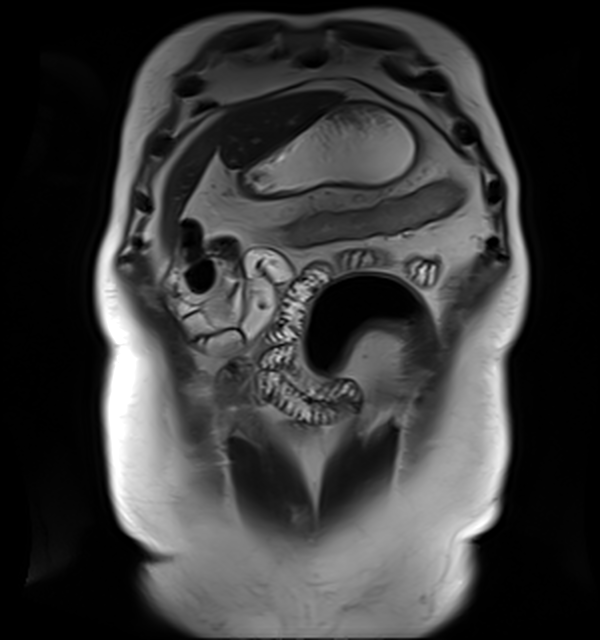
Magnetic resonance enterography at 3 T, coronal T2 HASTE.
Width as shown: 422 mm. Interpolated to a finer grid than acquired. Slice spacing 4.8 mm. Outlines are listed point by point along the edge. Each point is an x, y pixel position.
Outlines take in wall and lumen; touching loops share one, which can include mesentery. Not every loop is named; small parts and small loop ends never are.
The stomach occupies outline 354,100 387,106 415,126 421,136 421,157 409,175 377,189 326,185 279,199 252,199 240,191 240,172 279,150 318,116 329,114.
Small intestine, 2 separate parts: outline 182,218 197,218 201,222 204,244 216,236 233,236 239,240 238,256 252,248 271,248 287,256 295,266 296,276 314,260 325,260 335,268 336,254 348,248 377,248 387,254 387,265 359,269 336,267 331,279 307,302 305,323 295,342 295,359 304,376 318,380 351,378 357,382 363,392 363,403 357,413 344,415 321,427 300,427 269,403 220,403 216,399 214,380 228,358 206,355 186,341 180,322 168,307 166,280 173,278 182,292 201,304 201,309 212,322 227,326 228,288 222,283 222,278 226,272 234,271 234,260 216,259 213,287 207,293 192,293 182,279 182,272 188,267 180,247, excluding the area inside outline 256,340 259,340 259,343 255,350 255,363 252,363 242,355 242,352 and outline 244,384 245,384 245,391 243,393 238,393 242,389 242,386; outline 414,254 424,258 437,256 441,260 439,279 433,287 418,287 406,277 402,264.
The transverse colon is seen at outline 438,180 459,182 465,190 465,203 457,213 417,229 406,229 395,235 338,241 327,247 312,245 307,249 292,247 284,239 288,224 307,220 318,212 377,206 388,196 405,198.
Sigmoid colon: outline 346,272 391,272 407,280 423,296 437,326 441,348 441,359 433,369 414,367 404,373 404,344 393,333 381,329 372,329 362,335 349,354 345,367 331,377 320,377 306,365 304,334 310,323 308,310 322,286.